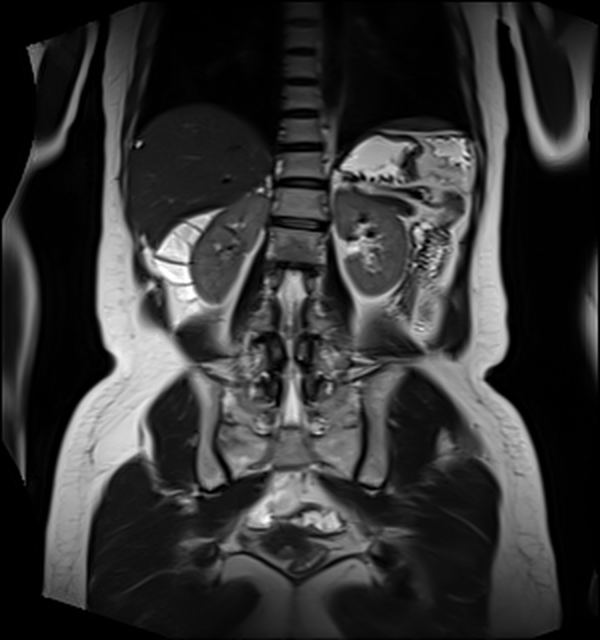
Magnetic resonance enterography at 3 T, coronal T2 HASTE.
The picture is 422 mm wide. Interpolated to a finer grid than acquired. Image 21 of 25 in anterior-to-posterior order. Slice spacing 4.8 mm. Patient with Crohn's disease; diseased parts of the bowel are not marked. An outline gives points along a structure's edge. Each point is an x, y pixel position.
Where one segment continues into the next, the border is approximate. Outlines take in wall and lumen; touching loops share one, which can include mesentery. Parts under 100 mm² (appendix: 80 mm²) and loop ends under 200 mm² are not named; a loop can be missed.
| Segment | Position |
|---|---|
| stomach | outline 372,130 380,134 409,134 419,142 421,153 415,162 417,179 411,185 352,181 338,171 338,162 348,148 |
| small intestine | outline 264,504 271,508 271,523 263,529 252,527 248,523 250,514; outline 422,302 433,304 435,325 427,337 416,337 412,329 412,318 416,317; outline 436,228 443,228 451,234 451,245 441,277 430,281 422,289 420,282 414,279 418,271 416,254 422,245 424,234 |
| ascending colon | outline 194,212 211,212 213,217 191,250 191,273 199,301 186,303 178,299 174,288 156,271 152,250 176,222 |
| descending colon | outline 446,204 453,204 461,213 453,221 444,217 437,227 423,234 421,245 415,254 417,271 411,280 411,325 407,321 398,323 392,317 390,302 412,249 410,226 418,218 427,218; outline 432,134 463,136 471,150 469,169 460,171 436,157 432,146 424,143 424,138 |
| sigmoid colon | outline 304,502 321,504 335,510 345,522 343,531 333,537 326,537 309,527 298,529 288,525 286,514 293,512 |
| rectum | outline 304,544 321,544 327,548 327,555 317,567 307,573 290,573 288,566 |